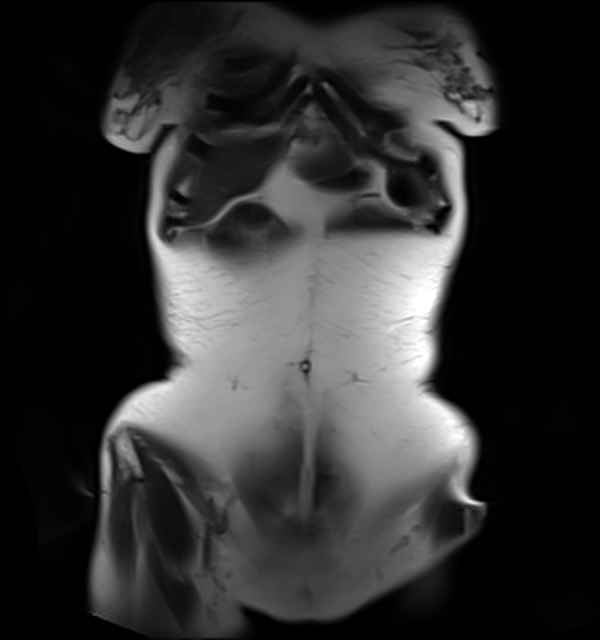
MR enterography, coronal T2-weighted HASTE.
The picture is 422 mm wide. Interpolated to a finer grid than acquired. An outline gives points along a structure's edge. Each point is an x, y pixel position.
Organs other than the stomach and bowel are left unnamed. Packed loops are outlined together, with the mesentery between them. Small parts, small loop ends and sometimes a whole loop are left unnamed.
This slice shows the stomach and the transverse colon on the patient's left.
The stomach lies at outline (356, 166) (365, 166) (371, 172) (371, 181) (361, 189) (348, 189) (347, 191) (314, 191) (312, 189) (314, 178) (323, 178) (328, 174) (339, 174).
The transverse colon lies at outline (400, 164) (413, 174) (419, 184) (421, 203) (417, 207) (400, 207) (386, 193) (388, 178) (392, 170).